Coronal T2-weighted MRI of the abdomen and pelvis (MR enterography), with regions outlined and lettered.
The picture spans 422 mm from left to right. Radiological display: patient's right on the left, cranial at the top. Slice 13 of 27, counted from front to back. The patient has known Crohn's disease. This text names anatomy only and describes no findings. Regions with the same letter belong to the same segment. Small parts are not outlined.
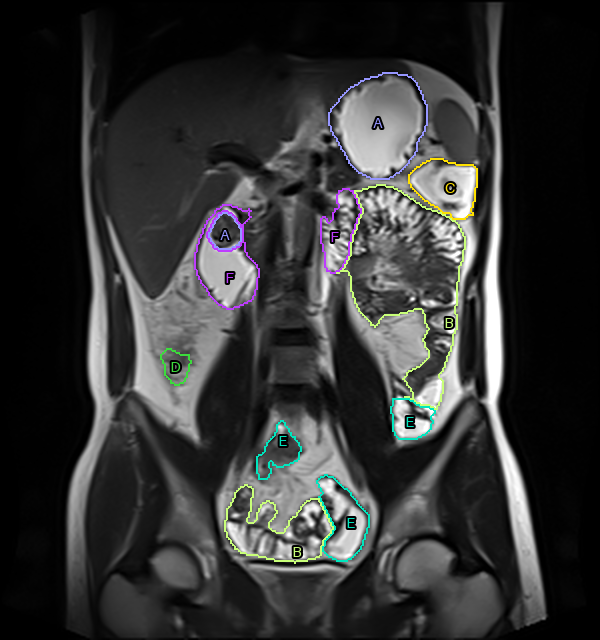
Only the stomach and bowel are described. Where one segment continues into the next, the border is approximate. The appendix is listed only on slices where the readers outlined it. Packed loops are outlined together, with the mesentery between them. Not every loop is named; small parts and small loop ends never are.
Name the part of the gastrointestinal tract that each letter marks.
A: stomach
B: small bowel
C: transverse colon
D: cecum
E: sigmoid colon
F: duodenum